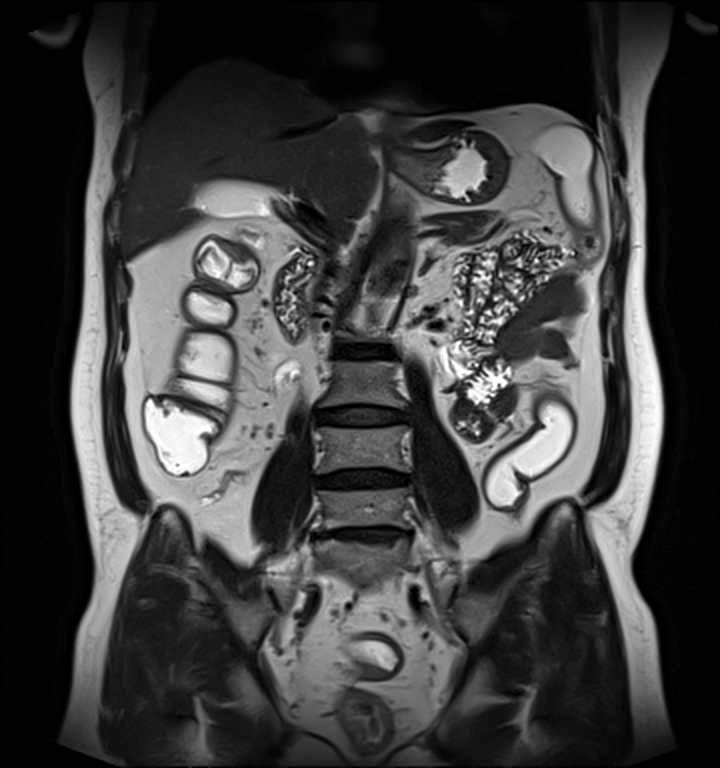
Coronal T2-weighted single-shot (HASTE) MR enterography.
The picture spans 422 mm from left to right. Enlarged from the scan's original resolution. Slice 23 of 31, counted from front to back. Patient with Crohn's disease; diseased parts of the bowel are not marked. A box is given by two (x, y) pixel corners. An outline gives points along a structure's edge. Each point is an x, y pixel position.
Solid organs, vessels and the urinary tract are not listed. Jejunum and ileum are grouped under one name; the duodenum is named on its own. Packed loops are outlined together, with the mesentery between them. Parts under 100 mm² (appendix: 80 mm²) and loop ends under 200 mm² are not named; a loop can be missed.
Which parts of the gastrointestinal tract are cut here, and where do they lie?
The slice passes through the stomach to the left of the midline, the duodenum to the right of the midline, the small intestine to the left of the midline, the ascending colon to the right of the midline, the descending colon to the left of the midline, the sigmoid colon and the rectum.
The stomach occupies box (428, 130)-(509, 205).
The duodenum lies at box (272, 238)-(317, 345).
The small intestine occupies outline (528, 222) (544, 242) (579, 252) (583, 262) (575, 268) (575, 285) (587, 288) (587, 311) (569, 344) (573, 365) (566, 367) (561, 361) (543, 357) (518, 365) (515, 379) (533, 387) (519, 394) (515, 427) (500, 427) (487, 441) (468, 443) (448, 421) (454, 394) (450, 380) (436, 365) (436, 346) (460, 319) (450, 285) (450, 264) (454, 254) (473, 254) (507, 244) (528, 227), excluding the area inside outline (560, 318) (565, 318) (565, 319) (562, 319) (559, 322) (559, 327) (550, 327) (548, 325) (550, 322) (553, 322) (554, 320) (559, 320).
The ascending colon lies at outline (236, 230) (263, 234) (265, 245) (259, 252) (261, 273) (257, 283) (249, 291) (233, 296) (237, 317) (227, 330) (237, 346) (233, 411) (223, 435) (211, 448) (209, 461) (191, 475) (170, 475) (158, 465) (154, 448) (142, 431) (140, 406) (144, 396) (159, 392) (172, 373) (174, 350) (188, 325) (180, 313) (180, 294) (194, 277) (192, 252) (196, 244) (210, 232) (227, 234).
Descending colon, 2 separate parts: outline (542, 390) (559, 392) (573, 406) (577, 414) (575, 443) (555, 469) (529, 484) (529, 495) (521, 507) (496, 511) (482, 495) (482, 470) (494, 452) (521, 438) (532, 427) (532, 400); outline (548, 122) (571, 122) (583, 128) (595, 148) (601, 241) (589, 247) (580, 243) (564, 219) (554, 178) (528, 147) (530, 130).
The sigmoid colon occupies outline (358, 632) (383, 632) (391, 637) (384, 637) (369, 655) (352, 661) (342, 651) (342, 646).
The rectum appears in 2 parts: box (336, 686)-(395, 757); outline (384, 638) (393, 638) (403, 650) (405, 661) (401, 671) (387, 681) (356, 679) (354, 660) (369, 656).